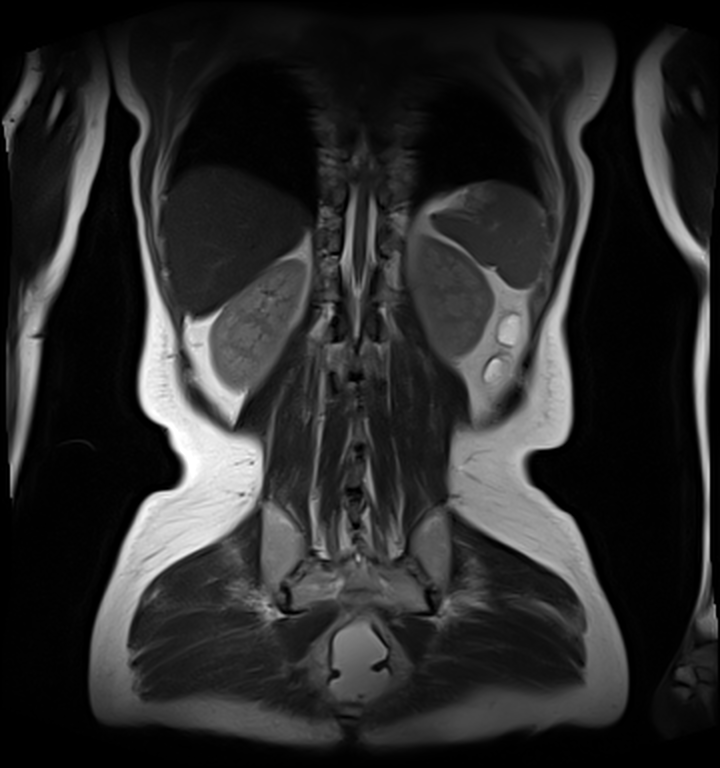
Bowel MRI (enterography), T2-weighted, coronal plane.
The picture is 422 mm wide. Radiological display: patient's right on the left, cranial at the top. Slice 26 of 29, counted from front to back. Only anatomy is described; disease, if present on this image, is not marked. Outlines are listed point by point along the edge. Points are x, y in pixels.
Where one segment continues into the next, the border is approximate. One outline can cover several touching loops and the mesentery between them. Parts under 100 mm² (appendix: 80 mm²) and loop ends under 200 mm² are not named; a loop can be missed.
This slice shows the descending colon on the patient's left and the rectum.
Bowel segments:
- Descending colon: outline 494,352 505,354 507,367 499,387 490,391 482,376 484,364; outline 504,310 519,310 525,318 521,339 513,347 502,347 496,341 496,322
- Rectum: outline 356,616 369,618 387,640 395,683 379,699 340,703 326,693 328,640 338,626